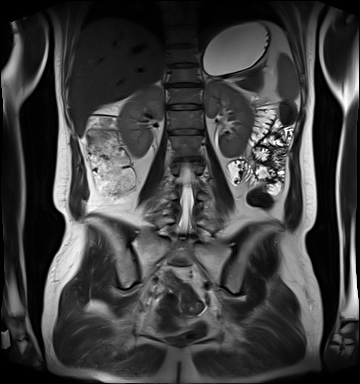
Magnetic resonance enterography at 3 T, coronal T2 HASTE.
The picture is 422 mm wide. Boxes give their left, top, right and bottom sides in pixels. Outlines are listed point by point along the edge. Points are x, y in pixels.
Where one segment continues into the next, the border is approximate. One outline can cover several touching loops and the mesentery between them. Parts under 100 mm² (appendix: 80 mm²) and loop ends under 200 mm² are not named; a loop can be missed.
Seen on this image: the stomach on the patient's left, the jejunum/ileum on the patient's left, the ascending colon on the patient's right, the descending colon on the patient's left, the sigmoid colon and the rectum.
{"stomach": "box left=201, top=20, right=270, bottom=77", "jejunum/ileum": "outline (262, 105) (270, 105) (276, 108) (279, 120) (284, 125) (293, 125) (293, 134) (285, 155) (283, 187) (276, 195) (272, 195) (268, 191) (267, 186) (262, 185) (261, 183) (249, 186) (242, 181) (234, 186) (229, 180) (227, 170) (228, 162) (240, 156) (250, 154) (248, 140) (254, 121) (255, 107)", "ascending colon": "box left=85, top=105, right=138, bottom=195", "descending colon": "box left=247, top=188, right=273, bottom=209; box left=279, top=100, right=297, bottom=124", "sigmoid colon": "outline (167, 270) (172, 271) (176, 277) (185, 284) (191, 284) (199, 296) (198, 302) (188, 302) (184, 306) (181, 305) (180, 290) (174, 290) (167, 286) (163, 281) (164, 278) (166, 277) (164, 273)", "rectum": "outline (169, 292) (176, 296) (176, 307) (180, 311) (182, 310) (181, 306) (184, 307) (188, 303) (196, 304) (200, 300) (203, 303) (204, 308) (200, 313) (194, 316) (177, 316) (169, 308) (167, 308) (166, 312) (163, 314) (158, 314) (156, 309) (159, 305) (159, 302); outline (199, 322) (204, 325) (204, 337) (191, 342) (170, 341) (170, 336) (193, 330) (194, 324)"}